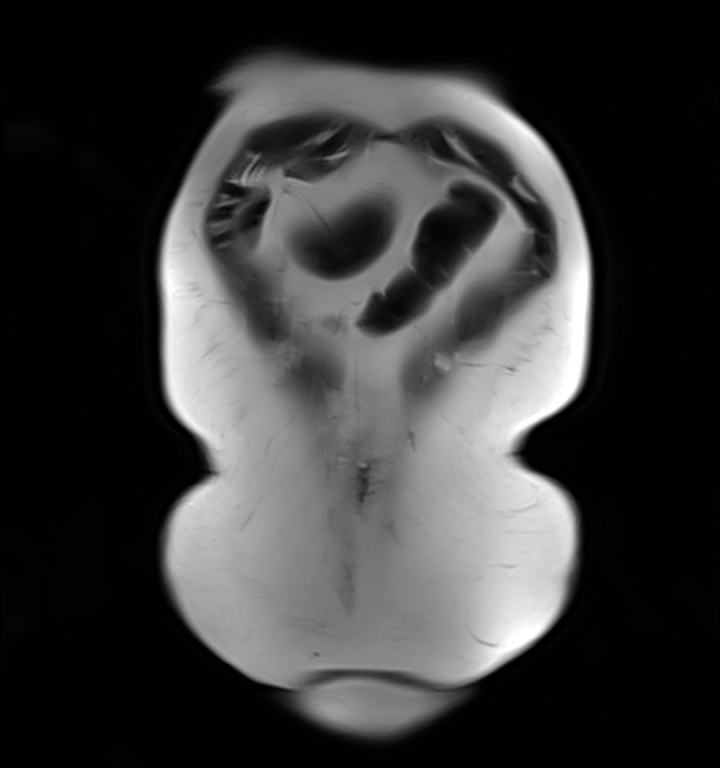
Coronal T2-weighted MRI of the abdomen and pelvis (MR enterography).
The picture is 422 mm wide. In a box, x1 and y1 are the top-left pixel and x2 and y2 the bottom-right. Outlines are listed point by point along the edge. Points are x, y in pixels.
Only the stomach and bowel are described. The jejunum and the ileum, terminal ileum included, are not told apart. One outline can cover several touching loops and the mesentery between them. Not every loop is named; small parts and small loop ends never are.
This slice shows the stomach and the transverse colon on both sides of the midline.
The stomach occupies box x1=288 y1=196 x2=391 y2=281.
Transverse colon, 2 separate parts: outline 262,190 269,192 267,209 261,214 255,235 248,237 240,231 240,212; outline 458,178 479,182 507,200 507,211 499,218 491,239 455,277 439,286 429,307 417,319 395,335 383,339 364,337 352,327 360,300 368,288 379,288 406,263 416,216 440,197 450,180.